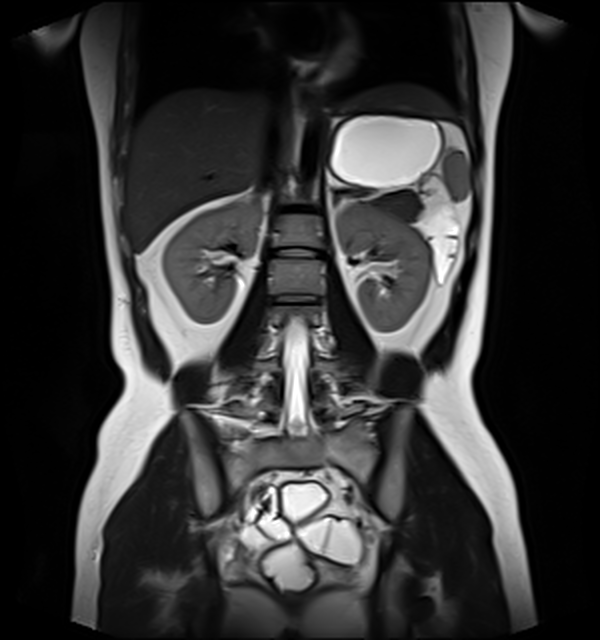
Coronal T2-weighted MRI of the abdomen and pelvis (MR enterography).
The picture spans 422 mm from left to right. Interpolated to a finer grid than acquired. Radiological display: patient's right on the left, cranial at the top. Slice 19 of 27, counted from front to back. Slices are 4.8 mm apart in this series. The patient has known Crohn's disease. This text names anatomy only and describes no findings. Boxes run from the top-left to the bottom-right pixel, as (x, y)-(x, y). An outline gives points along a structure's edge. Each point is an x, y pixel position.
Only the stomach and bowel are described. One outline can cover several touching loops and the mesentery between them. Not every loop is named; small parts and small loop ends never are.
This slice shows the stomach on the patient's left, the small intestine, the descending colon on the patient's left, the sigmoid colon and the rectum.
{"stomach": "box (328, 112)-(445, 191)", "small intestine": "outline (268, 486) (275, 486) (275, 515) (284, 526) (291, 528) (291, 539) (285, 543) (266, 541) (259, 547) (250, 547) (240, 539) (244, 514)", "descending colon": "box (414, 192)-(459, 285)", "sigmoid colon": "outline (324, 514) (343, 516) (355, 522) (365, 546) (363, 559) (357, 565) (348, 567) (330, 563) (292, 539) (292, 528) (311, 526)", "rectum": "box (258, 540)-(319, 593); box (276, 478)-(333, 527)"}